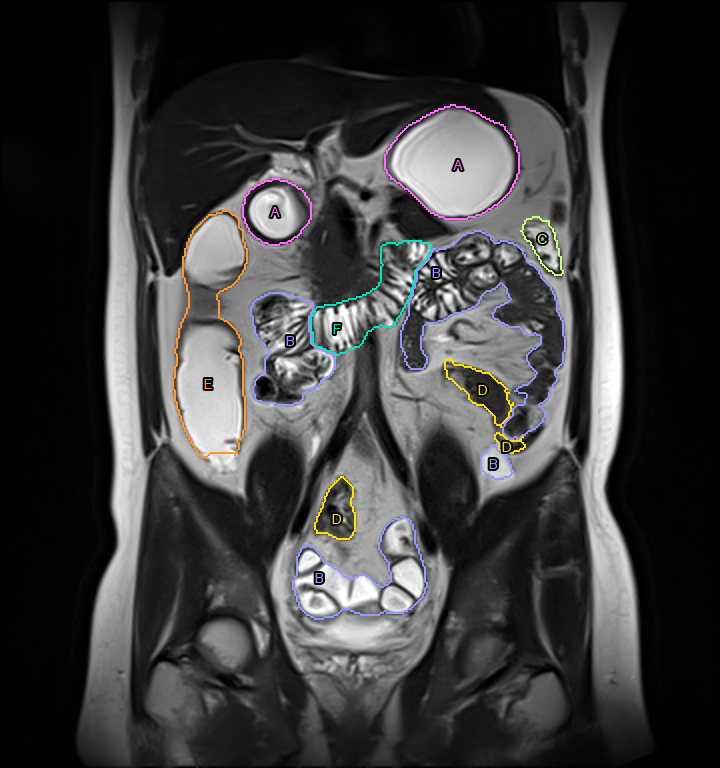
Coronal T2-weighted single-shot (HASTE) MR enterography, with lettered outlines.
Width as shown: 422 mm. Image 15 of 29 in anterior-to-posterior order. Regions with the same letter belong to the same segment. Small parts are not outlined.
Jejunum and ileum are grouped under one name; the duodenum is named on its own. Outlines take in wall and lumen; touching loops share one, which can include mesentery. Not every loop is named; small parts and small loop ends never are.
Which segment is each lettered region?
A: stomach
B: small bowel
C: descending colon
D: sigmoid colon
E: ascending colon
F: duodenum